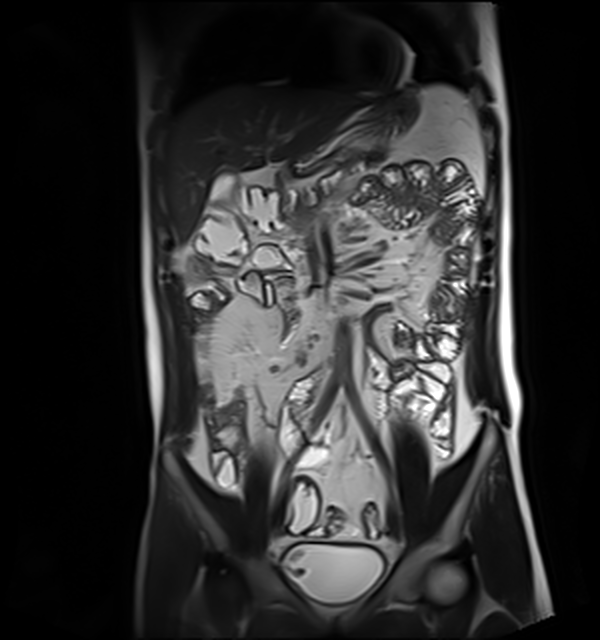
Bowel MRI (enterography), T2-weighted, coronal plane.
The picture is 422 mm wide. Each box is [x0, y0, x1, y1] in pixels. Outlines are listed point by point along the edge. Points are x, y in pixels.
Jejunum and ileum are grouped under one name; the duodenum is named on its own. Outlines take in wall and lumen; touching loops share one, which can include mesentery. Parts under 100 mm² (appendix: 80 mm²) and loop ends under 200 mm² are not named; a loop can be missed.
The stomach is seen at outline 398,94 411,94 421,104 421,115 407,133 393,139 368,141 344,153 317,173 276,187 274,174 290,158.
Small intestine (jejunum and ileum), 4 separate parts: outline 216,284 231,290 233,297 215,316 213,324 211,381 217,398 215,407 223,408 231,402 232,390 238,384 243,386 247,398 247,445 243,453 235,456 239,464 239,483 233,489 220,487 208,467 208,444 202,417 208,408 196,401 196,322 190,319 184,305 186,298 194,292 207,290; outline 262,242 279,244 285,257 295,266 293,275 299,292 295,305 301,308 303,315 297,324 297,335 283,347 278,347 284,319 282,314 273,305 271,309 266,309 258,305 255,299 238,293 234,285 236,278 254,267 252,252; outline 320,364 325,366 325,373 321,383 311,392 313,401 307,412 309,417 305,435 309,443 313,444 324,434 331,432 329,457 327,461 313,467 296,467 274,443 278,414 290,386; outline 444,158 461,160 483,196 483,217 479,218 473,232 473,255 467,274 469,285 461,314 465,320 461,332 463,343 457,357 447,364 453,375 447,380 445,393 431,417 402,419 395,409 390,409 387,419 380,421 374,415 376,392 364,381 360,316 378,302 393,302 393,311 382,313 373,326 379,351 390,364 400,358 417,360 411,349 394,347 392,326 401,320 411,326 414,336 426,335 424,326 430,321 428,298 438,276 442,275 444,248 438,247 428,235 430,224 438,217 435,211 431,219 413,229 388,229 358,213 346,196 358,189 360,178 368,174 379,176 382,168 392,162 427,160 437,166.
The ascending colon occupies box [186, 204, 251, 277].
The transverse colon occupies outline 374,148 387,150 387,157 379,165 364,169 344,181 319,203 302,205 293,213 288,213 281,222 285,228 283,233 266,235 238,209 238,184 257,184 262,188 286,190 305,188 344,162 371,152.
The sigmoid colon appears in 3 parts: outline 294,474 309,476 321,490 321,515 316,526 321,526 328,519 326,506 337,504 357,531 353,535 342,531 325,539 312,539 309,535 290,537 284,529 284,520 288,488; box [360, 502, 381, 541]; outline 450,378 455,380 455,445 451,457 442,461 428,436 430,420 446,393 446,384.